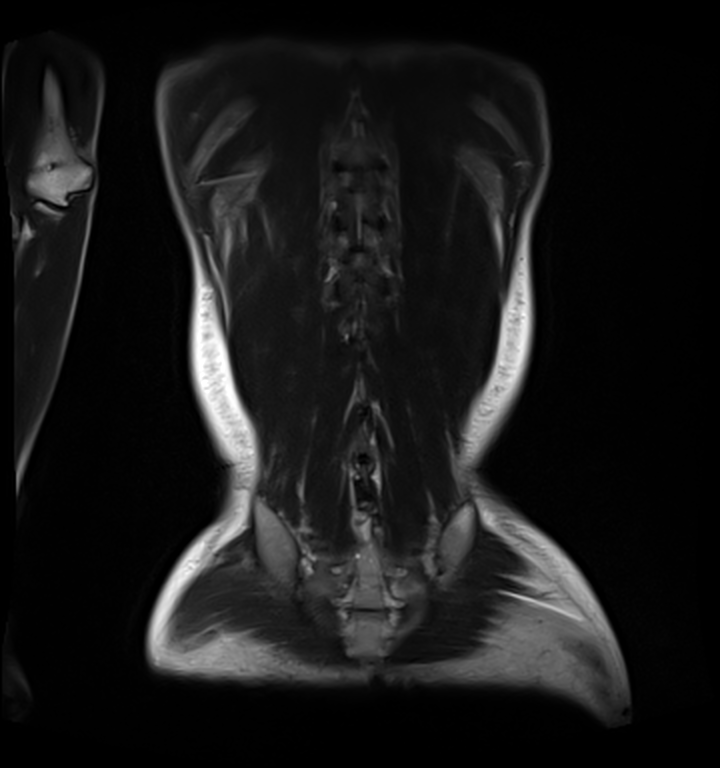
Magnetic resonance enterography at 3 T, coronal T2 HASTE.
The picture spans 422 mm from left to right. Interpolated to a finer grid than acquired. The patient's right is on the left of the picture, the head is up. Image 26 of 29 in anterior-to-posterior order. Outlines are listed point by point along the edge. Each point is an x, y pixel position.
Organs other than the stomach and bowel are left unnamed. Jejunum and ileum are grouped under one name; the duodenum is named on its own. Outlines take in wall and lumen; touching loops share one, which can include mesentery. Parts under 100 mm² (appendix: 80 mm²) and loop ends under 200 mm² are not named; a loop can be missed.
No stomach, small bowel, colon or rectum is identified on this slice.